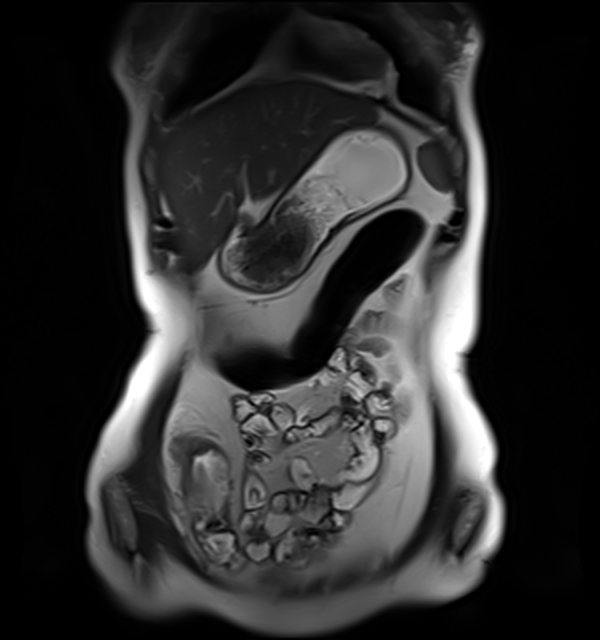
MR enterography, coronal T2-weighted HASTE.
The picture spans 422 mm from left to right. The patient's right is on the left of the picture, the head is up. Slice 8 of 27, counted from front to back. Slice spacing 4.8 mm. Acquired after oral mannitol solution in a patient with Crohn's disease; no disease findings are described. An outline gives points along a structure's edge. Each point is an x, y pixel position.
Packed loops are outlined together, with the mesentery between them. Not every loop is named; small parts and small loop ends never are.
The slice passes through the stomach on both sides of the midline, the jejunum/ileum on both sides of the midline and the transverse colon on both sides of the midline.
Gastrointestinal tract on this slice:
- Stomach: outline (360, 126) (389, 130) (403, 142) (411, 162) (411, 181) (405, 193) (344, 225) (315, 256) (311, 265) (289, 285) (273, 293) (252, 293) (230, 285) (218, 271) (218, 250) (236, 216) (240, 212) (251, 212) (255, 216) (253, 225) (257, 226) (328, 138) (344, 128)
- Jejunum/ileum: outline (368, 310) (391, 312) (401, 322) (401, 331) (395, 337) (377, 331) (358, 331) (358, 340) (379, 336) (389, 342) (389, 351) (381, 357) (367, 351) (359, 353) (375, 368) (380, 382) (390, 379) (386, 373) (388, 356) (395, 356) (399, 360) (401, 381) (393, 384) (393, 395) (402, 386) (407, 386) (411, 392) (409, 417) (397, 424) (397, 433) (381, 448) (383, 473) (373, 491) (351, 512) (351, 523) (337, 534) (335, 543) (316, 551) (301, 569) (278, 565) (271, 559) (261, 563) (246, 561) (239, 571) (212, 563) (190, 531) (186, 494) (182, 487) (182, 464) (178, 460) (196, 438) (213, 442) (225, 454) (229, 480) (227, 519) (243, 544) (246, 538) (238, 527) (238, 518) (242, 511) (240, 490) (244, 477) (244, 444) (238, 433) (238, 424) (232, 417) (230, 398) (234, 394) (271, 392) (276, 402) (289, 404) (310, 418) (317, 418) (332, 406) (339, 406) (345, 375) (340, 373) (325, 385) (314, 385) (306, 378) (326, 363) (332, 350) (344, 343) (348, 332), excluding the area inside outline (336, 430) (347, 434) (351, 448) (339, 483) (320, 483) (310, 462) (305, 457) (296, 455) (287, 466) (287, 477) (293, 487) (270, 493) (260, 475) (260, 470) (269, 466) (272, 461) (272, 456) (266, 449) (270, 440) (279, 440) (269, 446) (277, 454) (286, 446) (297, 444) (304, 438) (323, 438) and outline (294, 516) (297, 516) (303, 522) (303, 525) (300, 525) (299, 527) (294, 527) (292, 525) (294, 523); outline (404, 272) (409, 274) (411, 289) (397, 307) (390, 307) (384, 297) (384, 288) (397, 282)
- Transverse colon: outline (402, 206) (413, 208) (423, 216) (427, 227) (421, 241) (411, 257) (359, 304) (341, 339) (317, 371) (301, 381) (263, 391) (236, 387) (216, 371) (210, 363) (210, 356) (238, 340) (255, 340) (268, 348) (289, 348) (308, 315) (328, 268) (344, 251) (356, 230) (380, 212)